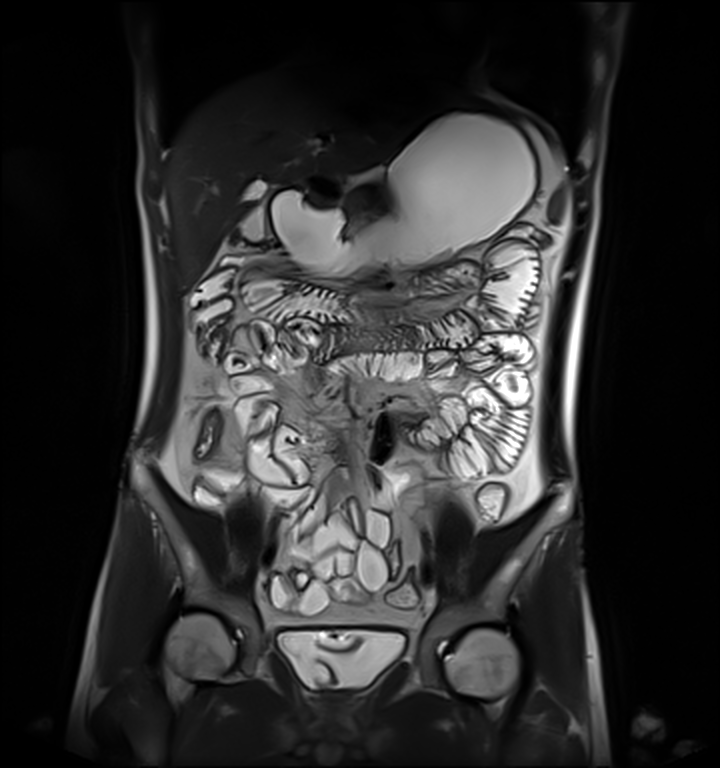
MR enterography, coronal T2-weighted HASTE.
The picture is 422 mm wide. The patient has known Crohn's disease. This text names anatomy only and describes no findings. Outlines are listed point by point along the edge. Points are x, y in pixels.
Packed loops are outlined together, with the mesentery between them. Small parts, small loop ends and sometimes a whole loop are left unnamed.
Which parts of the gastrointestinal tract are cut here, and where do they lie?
Seen on this image: the stomach on both sides, the jejunum/ileum on both sides, the ascending colon on the right side, the transverse colon on the left side, the descending colon on the left side and the sigmoid colon.
Stomach: outline 454,108 497,110 509,116 527,132 537,150 541,164 539,193 503,235 421,267 364,267 345,279 308,275 284,253 268,225 266,202 276,190 297,186 314,204 341,206 347,214 345,233 353,236 392,209 392,198 384,185 384,170 390,158 428,120.
The jejunum/ileum occupies outline 508,236 527,240 543,256 535,296 539,317 527,330 535,346 529,372 531,421 517,465 507,473 490,473 462,483 436,469 435,455 410,447 400,435 396,416 402,412 431,414 436,409 436,396 421,377 409,383 384,383 363,377 326,383 315,365 289,377 274,377 282,422 298,430 319,422 343,442 351,477 343,485 325,486 332,506 348,496 355,496 362,508 370,505 372,482 368,466 382,472 405,470 411,476 391,510 393,541 385,550 389,583 383,589 368,593 359,601 332,601 325,611 311,617 274,609 266,597 266,578 272,572 304,565 288,553 280,512 253,481 228,493 219,507 202,507 192,499 198,466 188,459 188,450 200,437 200,420 210,406 223,412 223,427 219,447 209,459 241,466 246,445 232,415 232,396 220,364 234,326 262,318 240,301 234,274 259,268 266,276 291,276 344,296 355,294 362,308 403,310 409,316 408,322 429,322 457,306 476,288 460,287 453,293 415,301 406,301 400,288 424,270 453,266 468,258 479,262 481,272 469,275 483,276 485,282 482,254 494,240, not counting the area inside outline 458,376 465,376 465,379 463,380 463,383 456,389 454,387 454,380 and outline 316,448 329,448 335,460 335,467 323,487 312,483 312,466 306,459 306,452.
The ascending colon appears in 2 parts: outline 232,254 243,256 245,261 233,274 235,285 229,290 233,298 233,331 218,367 198,351 196,332 186,323 188,316 194,313 188,305 188,298 194,284 203,282 208,274 219,270 220,260; outline 258,198 267,204 265,229 269,230 273,241 263,249 252,249 247,243 236,247 230,236 250,215 252,204.
The transverse colon is seen at outline 520,220 527,220 549,232 553,243 540,251 519,235 500,237.
The descending colon lies at outline 492,480 505,482 511,488 511,499 497,523 486,523 478,515 474,494 484,482.
The sigmoid colon appears in 2 parts: outline 382,414 387,414 393,422 395,449 385,463 378,465 370,459 370,444 376,422; outline 392,542 401,544 403,573 399,581 407,576 419,588 419,603 411,609 398,609 384,601 384,594 400,583 388,581 390,566 386,550.